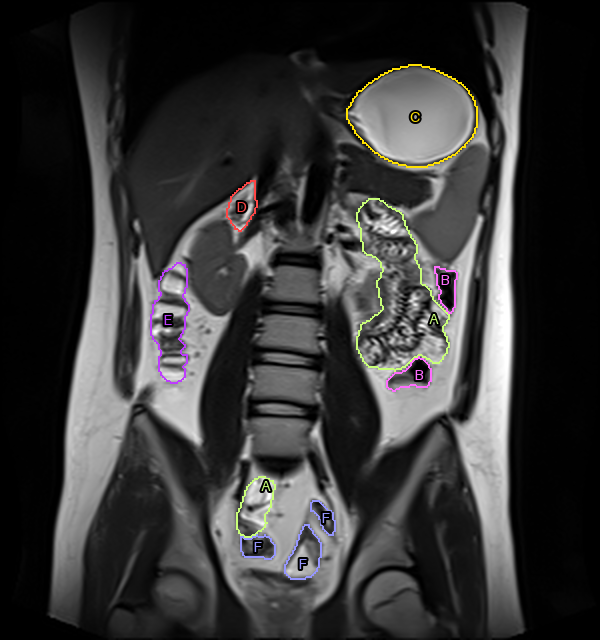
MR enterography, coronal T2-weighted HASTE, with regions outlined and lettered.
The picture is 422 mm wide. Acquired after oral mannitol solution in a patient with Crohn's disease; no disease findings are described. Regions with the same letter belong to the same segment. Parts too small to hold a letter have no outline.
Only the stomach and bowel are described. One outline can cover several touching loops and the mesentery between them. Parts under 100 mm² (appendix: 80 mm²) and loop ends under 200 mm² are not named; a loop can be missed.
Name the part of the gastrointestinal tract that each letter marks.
A: small bowel
B: descending colon
C: stomach
D: duodenum
E: ascending colon
F: sigmoid colon